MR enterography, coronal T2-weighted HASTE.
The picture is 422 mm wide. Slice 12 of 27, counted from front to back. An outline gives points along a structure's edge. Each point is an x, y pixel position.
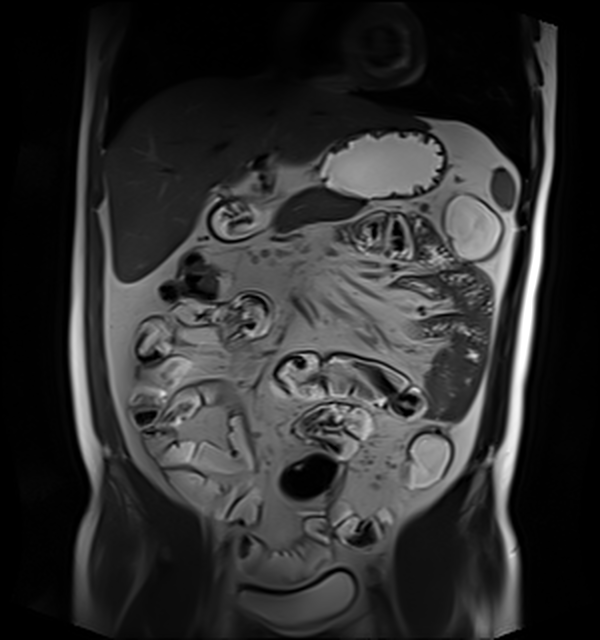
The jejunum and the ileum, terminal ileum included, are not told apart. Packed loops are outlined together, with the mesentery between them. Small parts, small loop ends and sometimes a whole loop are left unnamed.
{"stomach": "outline 232,196 253,200 269,216 269,225 245,241 222,243 208,231 206,216 216,202; outline 380,128 419,128 437,136 447,152 447,171 441,183 419,197 389,201 362,201 326,189 318,175 322,156 334,144 356,132", "jejunum/ileum": "outline 240,292 263,292 271,300 269,333 261,339 240,341 233,347 228,347 215,335 208,335 199,343 178,343 173,351 189,358 193,365 179,381 167,386 167,393 171,396 178,388 206,378 217,378 225,384 225,397 221,403 202,407 177,426 180,440 207,440 218,448 227,448 226,420 230,410 237,408 245,414 247,441 255,460 253,471 231,475 210,473 209,477 230,496 251,490 261,498 261,519 253,527 218,521 184,501 166,483 154,458 146,453 140,430 130,417 130,400 144,389 144,384 136,379 138,360 134,355 134,344 138,324 152,314 167,314 176,302 188,296 202,302 227,302; outline 320,508 325,510 331,526 333,555 319,571 307,577 288,579 274,573 265,557 244,559 240,555 240,540 244,534 257,536 268,550 287,550 302,537 302,512; outline 330,402 371,410 375,429 361,442 357,453 347,460 345,481 339,493 326,505 326,490 334,485 340,473 340,462 319,445 298,439 292,433 292,424 304,412; outline 374,210 425,216 451,253 460,262 469,262 483,270 493,284 493,313 485,367 475,399 459,423 428,419 430,398 424,387 424,374 430,369 434,354 446,342 439,337 416,339 410,335 410,326 414,322 443,312 446,304 392,285 404,274 422,271 415,261 400,261 371,251 362,253 338,241 334,235 338,226 349,224", "ascending colon": "outline 176,274 217,284 217,297 213,301 202,301 197,297 180,295 173,301 164,301 158,293 158,286", "transverse colon": "outline 188,250 197,250 218,272 225,270 231,278 231,287 222,291 213,281 176,273 180,256", "descending colon": "outline 460,192 479,196 503,222 501,243 495,255 485,261 470,263 458,257 442,229 442,210 446,202", "sigmoid colon": "outline 300,346 320,352 345,350 365,354 384,364 397,366 423,390 425,409 413,421 400,423 379,407 359,399 316,397 309,401 276,401 268,391 268,376 284,354; outline 312,452 331,456 337,462 337,475 321,495 309,501 290,499 280,491 278,478 286,466; outline 340,498 347,500 360,516 369,516 380,506 389,506 395,512 395,525 373,551 350,549 334,539 326,510; outline 426,426 439,426 451,438 455,448 453,461 441,481 423,491 408,491 402,483 406,444"}